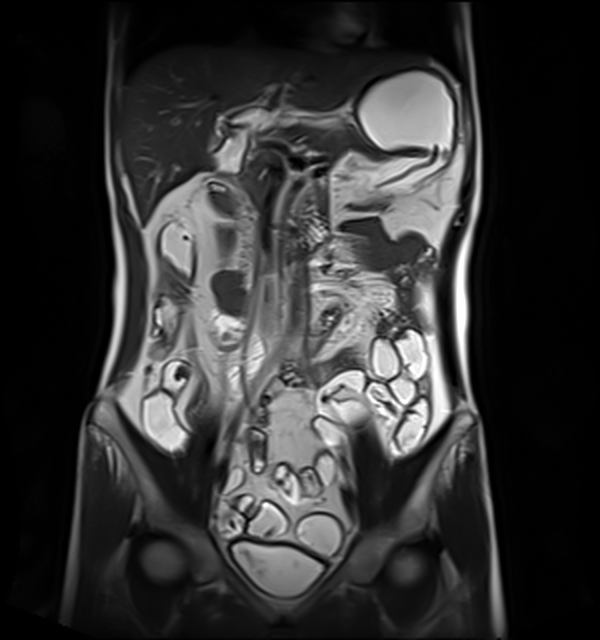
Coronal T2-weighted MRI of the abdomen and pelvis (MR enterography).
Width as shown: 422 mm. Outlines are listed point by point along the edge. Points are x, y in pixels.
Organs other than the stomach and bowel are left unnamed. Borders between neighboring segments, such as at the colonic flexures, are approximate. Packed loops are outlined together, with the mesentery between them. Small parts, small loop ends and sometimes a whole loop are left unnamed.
Seen on this image: the stomach to the left of the midline, the duodenum, the jejunum/ileum on both sides of the midline, the ascending colon to the right of the midline, the transverse colon to the left of the midline, the descending colon to the left of the midline and the sigmoid colon.
The stomach is seen at outline 406,68 433,68 447,78 455,92 457,143 451,161 411,195 360,191 346,179 348,162 357,160 362,166 375,164 382,154 362,135 352,113 354,102 372,80.
The duodenum appears in 2 parts: outline 232,130 247,132 249,149 243,171 239,175 226,177 214,171 210,154; outline 314,186 325,188 329,194 329,223 327,235 319,247 310,249 299,237 294,237 292,214 304,194.
The jejunum/ileum appears in 6 parts: outline 190,332 195,336 193,353 197,367 207,382 207,389 199,409 188,419 186,408 200,381 200,374 194,371 175,404 175,413 187,428 189,437 183,449 170,453 144,431 140,421 140,400 150,390 158,387 162,366 168,360 186,353 186,336; outline 214,180 225,184 237,202 231,215 216,211 210,203 208,186; outline 220,270 235,270 243,274 243,297 239,313 247,322 251,335 261,338 265,344 265,359 261,369 253,379 245,382 239,393 230,389 226,370 228,366 242,361 242,348 222,351 214,339 212,320 218,311 218,302 210,280; outline 232,466 245,470 245,481 237,491 240,494 251,494 255,498 255,509 245,520 243,533 226,539 214,529 214,506 224,478; outline 366,216 377,216 392,240 406,230 415,230 435,248 435,267 427,279 417,284 417,307 427,322 425,341 429,369 417,384 417,397 399,412 395,423 389,427 374,413 366,398 358,395 357,399 365,404 367,411 363,417 345,426 347,439 337,450 337,477 319,497 290,505 282,499 272,481 272,470 278,462 287,462 294,470 309,466 316,452 326,447 310,427 310,420 316,415 314,390 286,387 267,406 269,423 263,428 267,437 257,427 250,427 246,433 250,427 250,410 286,360 315,364 331,358 340,348 353,346 368,367 368,348 376,335 374,320 394,290 383,273 368,271 358,263 350,236 338,231 340,222; outline 330,304 339,304 343,317 329,337 320,341 316,335 318,318 322,310.
Ascending colon: outline 176,218 187,220 195,234 195,281 191,301 181,320 177,343 160,359 148,353 152,343 150,324 158,279 156,236 166,222.
The transverse colon is seen at outline 376,196 389,198 391,202 389,211 385,213 358,213 344,209 344,204 348,202 361,202.
The descending colon is seen at outline 424,376 431,380 431,423 417,447 394,457 388,449 388,442 406,408 418,397 418,384.
Sigmoid colon, 3 separate parts: outline 264,498 277,502 291,520 289,529 275,539 256,539 244,533 246,520; outline 250,428 261,430 267,438 267,465 261,473 254,473 250,469 246,439; outline 318,510 337,516 345,528 345,541 333,557 322,557 310,551 294,535 296,520.